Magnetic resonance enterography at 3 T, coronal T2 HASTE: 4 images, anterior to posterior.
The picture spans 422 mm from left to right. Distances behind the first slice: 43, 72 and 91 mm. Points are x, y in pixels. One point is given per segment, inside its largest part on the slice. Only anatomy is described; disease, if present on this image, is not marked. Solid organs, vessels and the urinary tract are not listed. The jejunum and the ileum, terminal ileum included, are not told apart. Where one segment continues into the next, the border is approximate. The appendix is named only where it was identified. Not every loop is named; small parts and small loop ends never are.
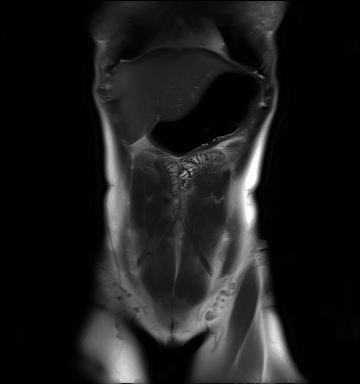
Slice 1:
Stomach (226, 106), small intestine (jejunum and ileum) (185, 172).
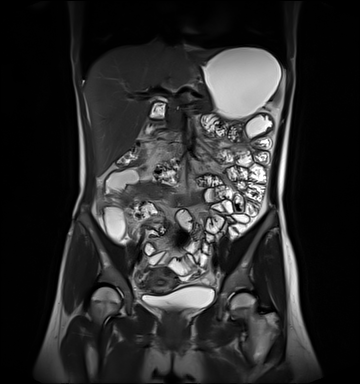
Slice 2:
Stomach (240, 80), duodenum (158, 109), small intestine (jejunum and ileum) (261, 178), ascending colon (136, 157), transverse colon (261, 124), sigmoid colon (114, 216).
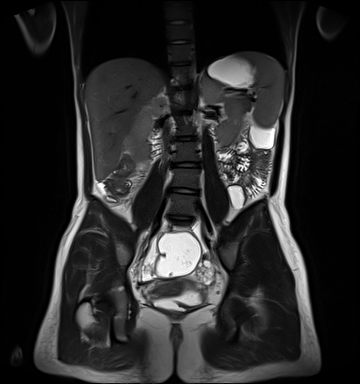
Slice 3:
Stomach (238, 73), duodenum (155, 139), small intestine (jejunum and ileum) (259, 181), ascending colon (117, 187), descending colon (260, 138), sigmoid colon (183, 247), rectum (190, 296).
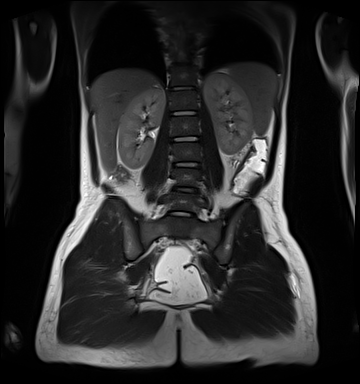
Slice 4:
Ascending colon (121, 174), descending colon (253, 164), sigmoid colon (174, 255), rectum (182, 286).
Course from stomach to rectum: stomach on slices 1, 2 and 3; duodenum on slices 2 and 3; small intestine (jejunum and ileum) on slices 1, 2 and 3; ascending colon on slices 2, 3 and 4; transverse colon on slice 2; descending colon on slices 3 and 4; sigmoid colon on slices 2, 3 and 4; rectum on slices 3 and 4.